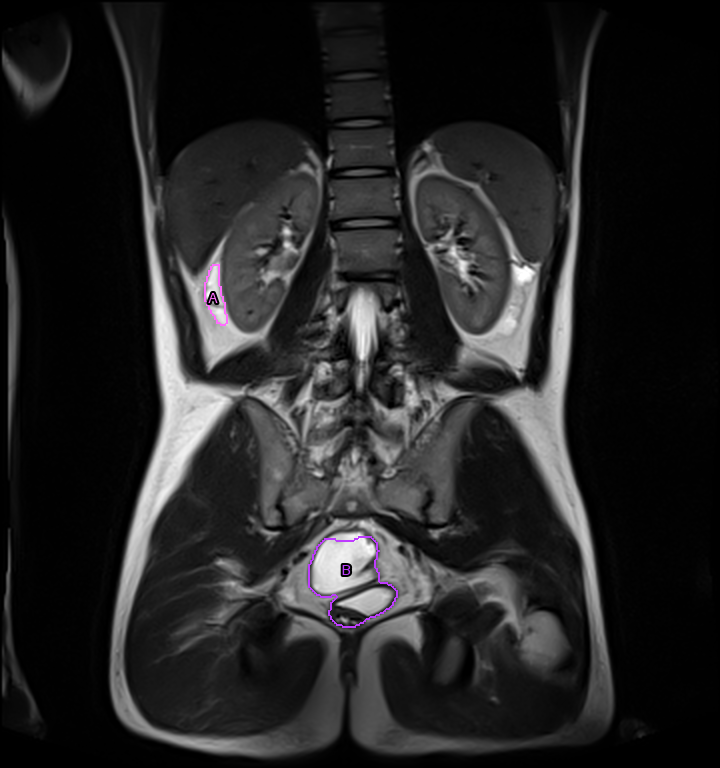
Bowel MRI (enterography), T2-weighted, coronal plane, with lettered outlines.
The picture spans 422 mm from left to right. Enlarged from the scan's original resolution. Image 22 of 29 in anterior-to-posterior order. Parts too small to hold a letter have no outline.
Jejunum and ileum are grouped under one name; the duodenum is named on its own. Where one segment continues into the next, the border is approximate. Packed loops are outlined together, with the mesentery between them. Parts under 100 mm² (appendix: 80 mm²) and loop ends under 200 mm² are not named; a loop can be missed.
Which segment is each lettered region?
A: ascending colon
B: rectum